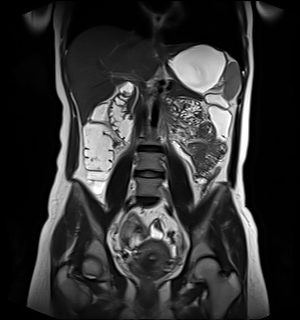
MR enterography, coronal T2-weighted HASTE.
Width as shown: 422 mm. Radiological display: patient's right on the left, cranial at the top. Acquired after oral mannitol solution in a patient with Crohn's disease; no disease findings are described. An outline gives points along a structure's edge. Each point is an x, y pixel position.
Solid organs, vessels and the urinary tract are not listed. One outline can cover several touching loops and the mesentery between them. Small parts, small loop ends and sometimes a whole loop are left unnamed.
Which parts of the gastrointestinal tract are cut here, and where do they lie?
Seen on this image: the stomach on the patient's left, the duodenum on both sides of the midline, the small intestine, the ascending colon on the patient's right, the transverse colon on the patient's left, the descending colon on the patient's left and the sigmoid colon on the patient's left.
The stomach lies at outline 196,44 210,45 222,51 227,58 224,72 218,84 203,94 198,94 184,87 168,71 165,64 169,57.
The duodenum appears in 2 parts: outline 126,80 131,81 135,86 135,93 127,103 128,109 133,119 133,129 129,143 125,143 112,130 107,115 109,104 118,92 119,84; outline 168,98 170,98 172,100 172,103 176,108 177,111 176,116 172,115 168,112 168,108 169,107 169,104 167,101.
Small intestine, 2 separate parts: outline 130,214 134,214 137,216 147,229 150,227 151,223 155,218 159,218 161,230 164,233 163,237 160,239 156,239 149,234 145,237 141,238 141,242 137,246 134,248 129,248 127,244 124,242 121,234 127,224, not counting the area inside outline 136,228 137,228 138,229 139,229 140,230 140,232 141,233 140,234 139,234 139,230 136,229; outline 178,97 187,97 199,100 204,113 215,129 216,136 221,140 225,140 224,144 226,151 222,158 215,164 219,165 199,176 205,178 207,182 204,185 194,181 190,165 178,154 171,143 175,136 170,134 168,128 172,121 171,116 176,117 178,115 178,111 174,103 175,99.
Ascending colon: outline 103,102 108,103 105,119 102,122 107,127 109,135 112,138 114,155 112,167 104,187 100,194 96,194 88,181 87,172 83,163 81,129 89,119 94,107.
The transverse colon lies at outline 208,93 219,93 228,102 229,109 232,112 228,137 222,138 221,135 217,133 212,118 207,113 207,103 204,100 204,96.
The descending colon is seen at outline 220,165 223,168 222,172 219,173 214,178 208,189 208,192 205,195 204,198 202,197 201,191 203,187 209,182 207,181 205,177 200,176 206,172 214,170.
Sigmoid colon: outline 169,230 174,231 175,237 177,240 175,244 175,256 171,255 170,251 171,244 166,234 167,231.